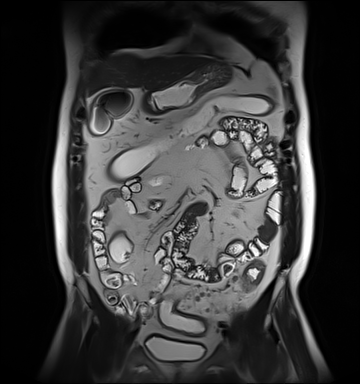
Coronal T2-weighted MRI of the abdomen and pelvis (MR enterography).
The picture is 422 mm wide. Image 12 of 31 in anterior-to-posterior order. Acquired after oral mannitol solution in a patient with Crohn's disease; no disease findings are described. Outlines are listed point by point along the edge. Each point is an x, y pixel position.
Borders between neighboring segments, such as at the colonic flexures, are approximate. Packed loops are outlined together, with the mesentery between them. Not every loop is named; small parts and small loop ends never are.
Seen on this image: the stomach on both sides of the midline, the small intestine (jejunum and ileum) on both sides of the midline, the transverse colon on both sides of the midline and the sigmoid colon.
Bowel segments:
- Stomach: outline (214, 63) (224, 63) (231, 68) (232, 78) (225, 85) (207, 91) (191, 105) (184, 108) (172, 109) (159, 115) (146, 113) (142, 109) (142, 99) (148, 92) (186, 79) (203, 66)
- Small intestine (jejunum and ileum): outline (225, 116) (245, 117) (264, 122) (268, 126) (269, 135) (273, 137) (276, 142) (276, 164) (282, 190) (281, 222) (268, 249) (248, 262) (238, 262) (233, 273) (218, 282) (205, 282) (185, 277) (179, 281) (172, 279) (162, 294) (162, 297) (158, 300) (156, 307) (153, 308) (152, 314) (144, 320) (139, 317) (116, 314) (103, 294) (104, 287) (98, 276) (90, 244) (91, 212) (98, 205) (101, 195) (106, 190) (119, 188) (125, 181) (138, 175) (140, 177) (142, 189) (131, 196) (131, 199) (137, 208) (137, 213) (130, 215) (125, 209) (124, 201) (119, 197) (109, 205) (108, 219) (104, 229) (107, 241) (115, 232) (123, 231) (133, 244) (133, 249) (125, 263) (117, 264) (109, 256) (108, 262) (113, 270) (133, 275) (137, 283) (124, 283) (118, 289) (118, 292) (132, 295) (139, 301) (148, 299) (150, 292) (162, 276) (161, 267) (155, 263) (153, 259) (153, 255) (160, 243) (161, 235) (173, 228) (189, 205) (197, 201) (204, 201) (208, 205) (207, 211) (196, 218) (198, 230) (191, 240) (187, 252) (187, 255) (192, 258) (196, 264) (208, 262) (214, 266) (218, 253) (223, 251) (231, 240) (238, 238) (246, 243) (257, 234) (257, 228) (264, 222) (264, 209) (273, 188) (255, 197) (230, 198) (225, 194) (225, 188) (231, 179) (233, 163) (221, 148) (216, 145) (208, 145) (203, 148) (195, 146) (189, 150) (185, 149) (187, 145) (193, 144) (199, 136) (203, 134) (208, 135) (213, 130) (217, 129) (218, 121), minus the area inside outline (233, 141) (237, 141) (240, 143) (246, 155) (245, 159) (247, 163) (251, 167) (255, 168) (261, 175) (261, 176) (256, 179) (246, 189) (246, 186) (248, 182) (247, 164) (245, 159) (235, 147); outline (150, 199) (162, 199) (162, 207) (158, 211) (150, 210) (147, 206) (147, 203)
- Transverse colon: outline (115, 88) (129, 90) (133, 95) (133, 104) (127, 113) (113, 120) (110, 129) (105, 134) (94, 136) (89, 132) (86, 123) (90, 104) (94, 97) (102, 91); outline (221, 94) (262, 94) (275, 102) (275, 107) (270, 113) (263, 116) (236, 111) (220, 111) (202, 129) (186, 135) (166, 150) (161, 151) (142, 172) (122, 182) (112, 181) (108, 177) (106, 171) (108, 163) (117, 153) (144, 143) (151, 138) (160, 135) (164, 131) (173, 128) (206, 100)
- Sigmoid colon: outline (165, 296) (169, 296) (174, 300) (176, 311) (205, 318) (208, 324) (205, 334) (200, 337) (192, 337) (165, 328) (159, 322) (157, 316) (158, 302); outline (253, 260) (260, 260) (264, 263) (264, 272) (259, 283) (251, 291) (244, 292) (241, 286) (241, 278) (245, 267)